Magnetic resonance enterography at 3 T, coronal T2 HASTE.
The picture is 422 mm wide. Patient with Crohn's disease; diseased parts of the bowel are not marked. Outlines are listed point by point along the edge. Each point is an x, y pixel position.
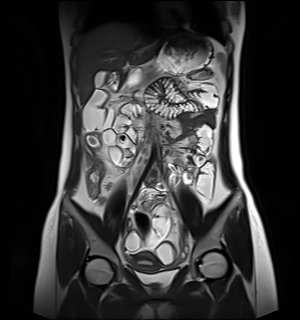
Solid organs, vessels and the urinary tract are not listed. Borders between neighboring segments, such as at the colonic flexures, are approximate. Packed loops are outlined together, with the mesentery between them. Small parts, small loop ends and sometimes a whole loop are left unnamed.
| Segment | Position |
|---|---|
| stomach | outline 136,66 140,66 143,69 143,78 139,85 132,87 129,86 120,91 111,91 107,87 107,78 113,71; outline 183,34 191,34 205,38 212,44 213,54 210,62 205,67 191,72 188,75 172,75 158,70 155,67 154,60 159,49 172,38 |
| small intestine | outline 96,159 102,161 105,166 105,172 99,183 99,194 97,196 103,198 103,202 101,204 91,201 87,194 87,186 85,181 85,173 94,165; outline 165,76 175,77 178,80 182,81 187,90 187,96 204,109 215,109 215,113 213,115 213,144 204,163 196,168 197,171 192,184 186,185 181,183 176,187 169,189 168,199 170,206 167,213 172,220 171,228 162,242 153,248 149,248 145,245 144,240 151,232 150,220 152,217 142,208 139,192 144,183 148,180 151,181 152,178 155,178 155,179 151,181 151,184 157,181 165,180 168,170 165,167 166,164 170,162 172,163 176,160 183,160 184,154 190,144 190,140 188,137 185,137 176,142 171,142 167,138 166,133 168,132 171,137 177,138 182,133 180,123 176,119 166,119 153,112 146,112 141,117 137,117 132,121 134,127 140,127 142,131 142,139 136,145 136,153 133,159 125,168 121,168 111,162 108,155 108,148 102,140 102,133 113,126 119,112 119,108 123,104 128,102 141,104 145,89 157,79; outline 128,219 131,220 130,228 135,229 140,239 140,247 136,251 130,253 126,252 124,247 124,239 127,234 |
| cecum | outline 85,153 87,153 91,156 95,157 94,163 89,168 85,167 85,161 86,160 84,158 |
| ascending colon | outline 95,131 101,134 102,145 95,152 99,158 85,151 84,136 86,133 92,133 |
| transverse colon | outline 96,88 104,89 109,93 109,98 104,104 104,107 108,110 114,110 116,117 112,126 108,126 92,132 86,132 82,128 81,110; outline 202,83 209,83 213,85 218,92 218,103 214,108 206,109 194,98 191,98 187,94 189,91 199,90 |
| descending colon | outline 203,68 209,68 212,72 212,75 208,79 192,80 188,77 191,73; outline 210,158 213,158 216,161 214,185 215,196 210,203 204,204 197,197 195,182 198,169 |
| sigmoid colon | outline 137,211 145,213 149,219 150,232 145,237 142,237 138,234 136,230 136,224 132,219 133,214; outline 165,240 170,241 176,250 174,260 170,264 164,264 154,250 |